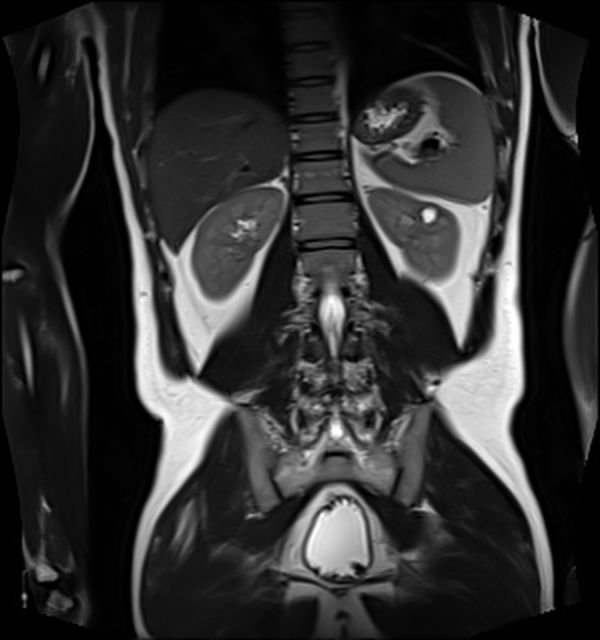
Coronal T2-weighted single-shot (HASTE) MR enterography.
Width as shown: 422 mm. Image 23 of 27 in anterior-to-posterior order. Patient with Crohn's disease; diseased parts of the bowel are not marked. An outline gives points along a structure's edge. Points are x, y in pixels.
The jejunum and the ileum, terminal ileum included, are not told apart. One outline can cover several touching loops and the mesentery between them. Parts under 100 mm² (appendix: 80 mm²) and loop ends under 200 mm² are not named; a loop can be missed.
The slice passes through the stomach, the sigmoid colon and the rectum.
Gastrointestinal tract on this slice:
- Stomach: outline 398,86 409,86 421,96 423,115 419,125 387,143 364,145 352,135 354,116 380,94
- Sigmoid colon: outline 340,494 349,494 350,496 357,498 359,500 359,505 356,505 355,507 353,505 334,507 332,505 332,500
- Rectum: outline 330,502 334,510 342,506 361,506 369,520 373,563 355,581 324,581 300,561 302,538 308,531 312,516 320,506